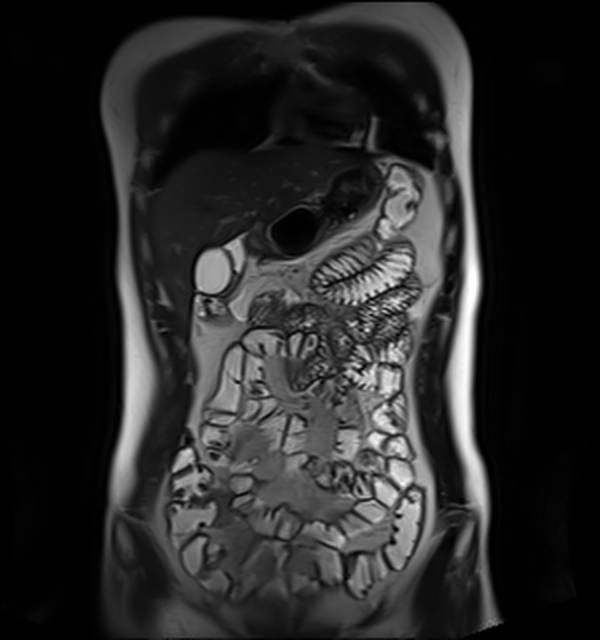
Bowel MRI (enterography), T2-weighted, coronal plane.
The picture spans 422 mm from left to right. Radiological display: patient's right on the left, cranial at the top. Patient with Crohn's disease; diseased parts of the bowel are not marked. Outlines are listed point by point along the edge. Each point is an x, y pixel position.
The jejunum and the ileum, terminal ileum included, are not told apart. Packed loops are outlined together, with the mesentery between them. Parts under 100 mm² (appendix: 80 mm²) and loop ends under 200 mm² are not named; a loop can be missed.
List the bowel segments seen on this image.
The slice passes through the stomach on both sides of the midline, the small bowel on both sides of the midline, the cecum to the right of the midline, the ascending colon to the right of the midline, the transverse colon on both sides of the midline and the sigmoid colon to the left of the midline.
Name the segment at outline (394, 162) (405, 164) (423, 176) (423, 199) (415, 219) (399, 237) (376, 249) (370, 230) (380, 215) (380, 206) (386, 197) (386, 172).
Transverse colon.
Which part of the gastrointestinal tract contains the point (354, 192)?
Stomach.
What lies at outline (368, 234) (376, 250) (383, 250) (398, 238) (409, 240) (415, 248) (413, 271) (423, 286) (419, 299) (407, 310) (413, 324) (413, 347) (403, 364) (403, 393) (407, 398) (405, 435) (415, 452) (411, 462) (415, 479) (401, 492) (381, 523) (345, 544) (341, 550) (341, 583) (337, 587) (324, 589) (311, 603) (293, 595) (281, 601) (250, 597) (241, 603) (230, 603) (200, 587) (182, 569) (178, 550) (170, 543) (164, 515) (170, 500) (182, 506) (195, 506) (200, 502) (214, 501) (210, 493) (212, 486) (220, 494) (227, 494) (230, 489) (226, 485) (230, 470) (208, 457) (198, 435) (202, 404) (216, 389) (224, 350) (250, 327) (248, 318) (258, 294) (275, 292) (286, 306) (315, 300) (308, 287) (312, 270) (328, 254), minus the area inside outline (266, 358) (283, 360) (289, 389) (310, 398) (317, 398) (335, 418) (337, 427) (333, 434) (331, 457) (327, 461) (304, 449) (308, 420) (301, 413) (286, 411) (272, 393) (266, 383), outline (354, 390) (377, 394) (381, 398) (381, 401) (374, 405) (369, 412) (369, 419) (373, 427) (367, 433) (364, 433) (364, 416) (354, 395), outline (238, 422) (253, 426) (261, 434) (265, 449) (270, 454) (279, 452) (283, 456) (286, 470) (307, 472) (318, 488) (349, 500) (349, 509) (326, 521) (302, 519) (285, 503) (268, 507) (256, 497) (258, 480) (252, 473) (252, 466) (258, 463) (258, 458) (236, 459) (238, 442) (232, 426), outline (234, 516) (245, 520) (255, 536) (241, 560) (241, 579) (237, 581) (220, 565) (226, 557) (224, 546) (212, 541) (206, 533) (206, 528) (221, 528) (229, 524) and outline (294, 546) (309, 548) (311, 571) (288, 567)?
Small bowel.
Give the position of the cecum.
Outline (184, 430) (189, 430) (193, 436) (197, 461) (213, 472) (213, 485) (209, 490) (213, 501) (182, 505) (170, 495) (170, 476) (182, 471) (172, 471) (172, 464) (180, 455) (178, 438).
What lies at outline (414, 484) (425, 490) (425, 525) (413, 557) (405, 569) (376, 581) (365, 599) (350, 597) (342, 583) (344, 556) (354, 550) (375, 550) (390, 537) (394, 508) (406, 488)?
Sigmoid colon.